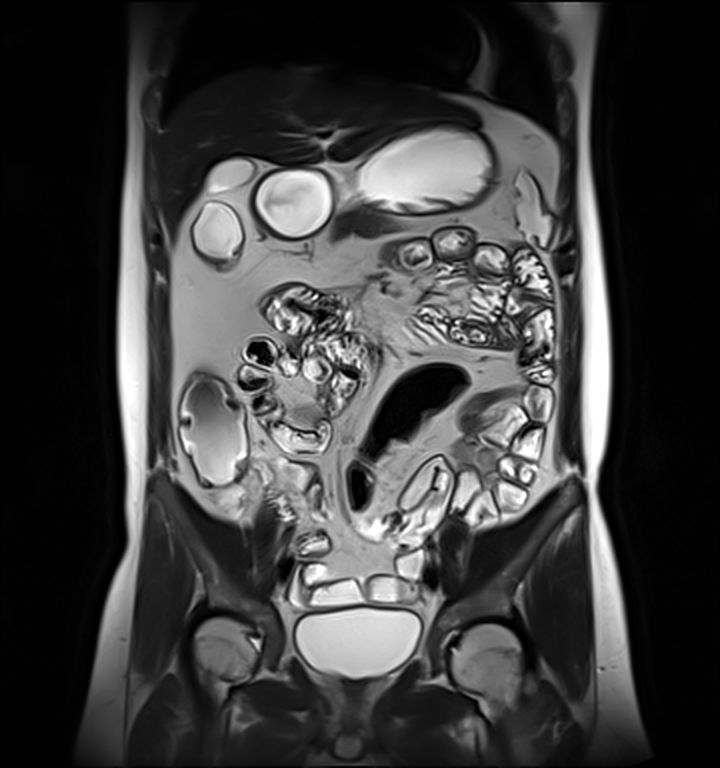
Coronal T2-weighted single-shot (HASTE) MR enterography.
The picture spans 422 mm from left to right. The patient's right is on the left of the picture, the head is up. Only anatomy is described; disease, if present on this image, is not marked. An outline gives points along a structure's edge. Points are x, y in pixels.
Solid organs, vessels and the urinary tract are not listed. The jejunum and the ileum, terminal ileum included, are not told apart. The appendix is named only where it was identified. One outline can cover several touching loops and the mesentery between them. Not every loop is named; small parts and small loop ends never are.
The slice passes through the stomach on both sides of the midline, the small intestine (jejunum and ileum) on both sides of the midline, the cecum on the patient's right, the ascending colon on the patient's right, the transverse colon on both sides of the midline, the descending colon on the patient's left and the sigmoid colon.
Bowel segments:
- Stomach: outline 442,122 477,128 495,148 499,162 497,183 479,205 439,215 394,215 371,205 342,205 317,235 303,241 280,241 258,229 248,198 264,172 282,166 335,166 347,176 394,134
- Small intestine (jejunum and ileum): outline 284,282 305,282 345,298 353,310 353,331 367,340 369,348 357,393 331,420 333,437 329,447 319,455 295,456 296,460 313,462 319,468 329,512 325,521 312,519 304,498 292,495 297,519 282,523 264,497 260,476 248,467 252,458 265,460 275,476 273,485 288,489 286,478 276,465 284,454 256,423 248,411 246,396 236,385 240,352 252,336 267,336 280,344 286,341 286,336 278,333 258,309 258,300, not counting the area inside outline 274,372 284,378 301,376 315,386 315,401 323,415 311,427 296,427 286,421 286,406 276,395; outline 440,226 469,226 480,242 493,242 508,250 531,246 551,278 555,308 555,379 551,387 555,405 547,422 535,481 527,488 529,495 523,507 495,525 472,529 459,517 448,515 427,542 431,557 419,580 421,591 415,601 294,607 286,599 286,588 300,562 323,562 334,578 393,574 394,550 385,541 376,543 362,537 356,529 358,522 397,510 398,494 426,458 443,454 452,459 452,446 462,437 458,410 476,392 494,388 521,390 526,385 515,351 455,343 426,345 408,333 410,318 424,304 441,306 452,316 461,316 470,305 471,283 440,287 434,281 435,267 398,269 380,261 380,248 386,242 427,236, not counting the area inside outline 492,448 503,450 503,453 495,460 495,467 480,473 476,462; outline 318,528 329,534 333,542 331,551 321,557 300,557 296,551 298,536
- Cecum: outline 196,454 243,458 245,473 237,481 247,486 247,515 241,521 234,521 222,511 206,495 206,488 196,481 190,467 190,460
- Ascending colon: outline 194,370 207,370 227,380 235,397 245,406 249,451 243,457 194,455 182,449 178,439 178,400 184,382
- Transverse colon: outline 208,198 231,204 241,216 245,228 243,255 239,263 225,273 206,265 192,251 188,237 190,222; outline 522,166 535,172 541,186 537,192 539,195 516,197 512,193 514,178
- Descending colon: outline 542,194 547,205 557,214 557,237 547,249 526,243 514,219 516,198
- Sigmoid colon: outline 434,362 467,372 467,393 428,417 425,427 405,444 403,451 371,468 375,474 371,503 363,511 354,511 348,503 346,468 358,459 360,444 382,400 404,372